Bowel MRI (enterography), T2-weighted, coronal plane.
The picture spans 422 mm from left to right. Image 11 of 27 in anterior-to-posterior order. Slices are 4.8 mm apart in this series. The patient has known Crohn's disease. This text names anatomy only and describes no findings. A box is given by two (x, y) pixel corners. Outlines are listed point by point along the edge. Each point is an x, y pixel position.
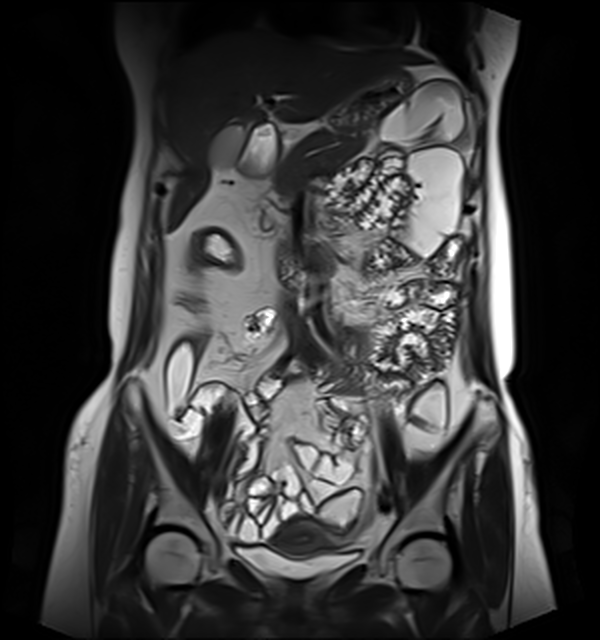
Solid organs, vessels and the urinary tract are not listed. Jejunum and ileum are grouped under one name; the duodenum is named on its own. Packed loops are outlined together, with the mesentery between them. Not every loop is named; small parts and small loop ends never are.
The stomach lies at outline (398, 70) (405, 70) (413, 76) (415, 89) (396, 103) (377, 125) (364, 127) (361, 131) (338, 131) (326, 121) (326, 114) (342, 98) (358, 88) (389, 78).
The duodenum appears in 2 parts: box (234, 120)-(283, 179); box (274, 240)-(335, 291).
Small intestine, 3 separate parts: outline (454, 234) (465, 238) (467, 261) (459, 300) (459, 327) (449, 365) (407, 396) (409, 401) (401, 415) (394, 415) (383, 401) (372, 403) (367, 408) (369, 445) (359, 456) (357, 471) (315, 508) (315, 515) (298, 513) (284, 521) (269, 539) (257, 543) (244, 543) (230, 535) (218, 517) (218, 506) (224, 499) (232, 470) (242, 455) (236, 441) (234, 416) (229, 411) (216, 411) (205, 420) (199, 437) (189, 441) (178, 441) (166, 431) (162, 382) (164, 358) (170, 346) (188, 330) (203, 332) (207, 336) (207, 345) (191, 380) (192, 394) (208, 380) (221, 380) (236, 390) (251, 390) (266, 370) (281, 376) (285, 387) (269, 402) (269, 435) (261, 454) (261, 465) (269, 474) (282, 464) (291, 464) (307, 482) (310, 474) (298, 465) (286, 440) (295, 436) (320, 450) (332, 449) (330, 438) (318, 423) (314, 402) (320, 394) (316, 391) (312, 372) (316, 368) (331, 368) (347, 362) (350, 359) (350, 334) (354, 330) (367, 330) (376, 322) (392, 317) (392, 312) (382, 305) (380, 296) (390, 286) (412, 278) (423, 278) (424, 260) (433, 256), excluding the area inside outline (176, 408) (181, 408) (183, 410) (183, 415) (181, 417) (176, 417) (174, 415) (174, 410) and outline (242, 482) (245, 497) (241, 503) (238, 503) (236, 501) (236, 488) (238, 487) (238, 484) (241, 484); box (244, 306)-(275, 339); outline (380, 142) (405, 152) (403, 171) (411, 182) (411, 197) (397, 237) (421, 261) (368, 279) (360, 271) (360, 260) (364, 250) (380, 239) (380, 234) (357, 227) (348, 227) (337, 233) (328, 231) (324, 227) (328, 215) (324, 192) (326, 184) (340, 168) (360, 156) (373, 156).
The cecum is seen at box (174, 290)-(209, 313).
The ascending colon is seen at box (182, 246)-(209, 271).
Transverse colon, 2 separate parts: box (190, 226)-(243, 273); outline (438, 78) (457, 84) (463, 96) (465, 127) (451, 142) (451, 147) (465, 160) (463, 217) (457, 233) (450, 235) (433, 255) (422, 259) (398, 237) (412, 197) (412, 182) (404, 171) (406, 152) (382, 141) (376, 126) (418, 86).
The descending colon lies at box (454, 130)-(471, 149).
The sigmoid colon appears in 2 parts: box (316, 486)-(365, 535); box (404, 378)-(449, 447).